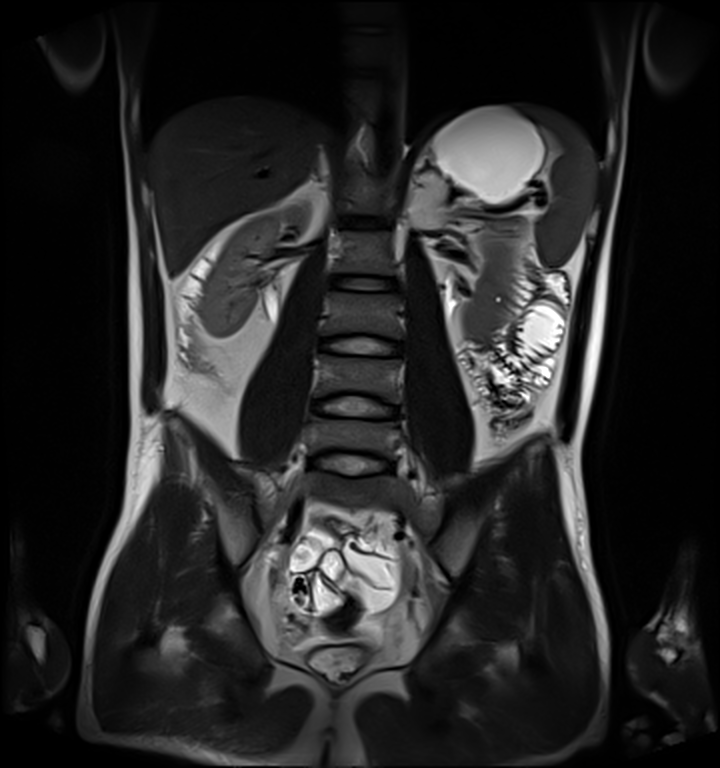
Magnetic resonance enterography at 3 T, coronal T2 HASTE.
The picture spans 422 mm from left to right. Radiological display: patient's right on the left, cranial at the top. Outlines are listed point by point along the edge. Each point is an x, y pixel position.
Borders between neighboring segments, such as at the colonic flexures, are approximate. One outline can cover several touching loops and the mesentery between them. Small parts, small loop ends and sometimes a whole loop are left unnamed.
{"stomach": "outline 478,104 513,106 539,126 547,144 545,163 527,191 499,207 472,203 458,193 432,167 428,155 428,140 434,130", "small bowel": "outline 318,526 338,538 359,532 383,542 397,556 401,585 391,607 366,613 362,600 353,593 346,593 341,603 323,617 302,615 290,605 286,585 288,554 310,528; outline 522,270 533,274 540,298 561,302 565,331 559,351 553,354 551,383 535,392 531,407 510,415 492,411 480,399 456,359 456,350 464,342 487,344 500,326 514,321 510,294", "cecum": "outline 190,348 197,348 215,366 215,373 209,379 196,377 182,365 180,360", "ascending colon": "outline 210,244 219,246 219,255 203,282 203,293 195,306 199,316 201,351 190,347 178,359 174,341 174,298 196,256", "descending colon": "outline 528,408 533,408 533,417 523,427 503,439 494,439 490,435 488,420 492,414 515,416; outline 540,268 563,270 569,276 571,303 555,293 538,293 536,272", "sigmoid colon": "outline 328,518 337,518 351,524 357,533 345,537 334,535 328,527", "rectum": "outline 340,642 363,642 371,646 373,655 351,679 330,683 304,663 304,656 318,644; outline 348,600 357,606 355,633 349,639 338,639 326,631 324,620 330,614 339,614"}